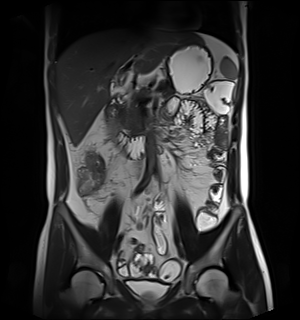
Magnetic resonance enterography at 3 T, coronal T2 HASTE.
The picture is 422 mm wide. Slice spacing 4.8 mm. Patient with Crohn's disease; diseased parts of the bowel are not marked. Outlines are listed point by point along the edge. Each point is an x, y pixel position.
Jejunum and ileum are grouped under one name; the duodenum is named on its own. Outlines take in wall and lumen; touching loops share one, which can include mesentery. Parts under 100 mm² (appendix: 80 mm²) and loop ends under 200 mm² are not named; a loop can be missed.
The slice passes through the stomach on both sides of the midline, the duodenum on both sides of the midline, the small intestine (jejunum and ileum) on both sides of the midline, the cecum on the patient's right, the ascending colon on the patient's right, the transverse colon on the patient's left and the sigmoid colon.
The stomach appears in 2 parts: outline 117,93 122,94 123,98 126,102 125,108 118,116 104,116 103,110 105,106 110,99; outline 193,43 204,45 210,51 213,59 213,69 209,79 198,91 188,95 182,95 177,93 173,88 167,74 165,62 176,49.
Duodenum, 2 separate parts: outline 116,116 120,119 123,127 122,130 130,136 138,134 146,135 154,127 159,124 160,125 159,135 156,136 153,147 145,152 142,159 128,159 116,147 111,137 109,136 108,125 105,120 103,120 106,117 113,118; outline 167,100 169,100 169,103 175,109 175,112 171,119 160,121 159,109 161,105.
Small intestine (jejunum and ileum), 3 separate parts: outline 131,238 135,238 139,243 144,244 144,251 153,255 154,265 157,269 156,278 149,278 145,276 137,278 130,276 124,277 117,272 117,259 120,257 128,261 133,256 133,250 136,245 131,243; outline 156,196 159,196 164,201 165,205 164,212 166,215 166,221 162,222 160,224 157,215 154,213 153,208 153,201; outline 175,95 180,98 190,97 193,99 201,99 216,115 227,115 228,117 226,172 223,179 221,201 215,213 210,211 206,206 206,201 209,198 209,188 216,181 213,176 213,168 210,166 211,161 206,156 207,148 195,146 194,140 189,136 189,131 182,126 175,125 172,122 176,109 170,103 169,99.
Cecum: outline 87,177 92,181 100,182 105,178 105,180 97,192 88,195 86,197 81,197 77,192 78,181 79,179 84,179.
The ascending colon lies at outline 88,151 94,151 98,153 104,160 105,177 100,181 92,180 88,176 84,178 79,178 78,168 81,166 85,166 85,157.
The transverse colon is seen at outline 217,79 230,80 235,83 230,109 227,114 216,114 199,97 205,86 210,81.
Sigmoid colon, 3 separate parts: outline 152,214 156,215 159,221 160,229 167,240 168,248 165,255 160,255 156,250 156,246 152,237; outline 170,258 178,259 182,264 182,270 180,275 173,281 165,281 158,277 157,273 160,265; outline 201,207 206,207 210,212 216,214 218,218 214,226 202,231 198,230 195,226 196,213.